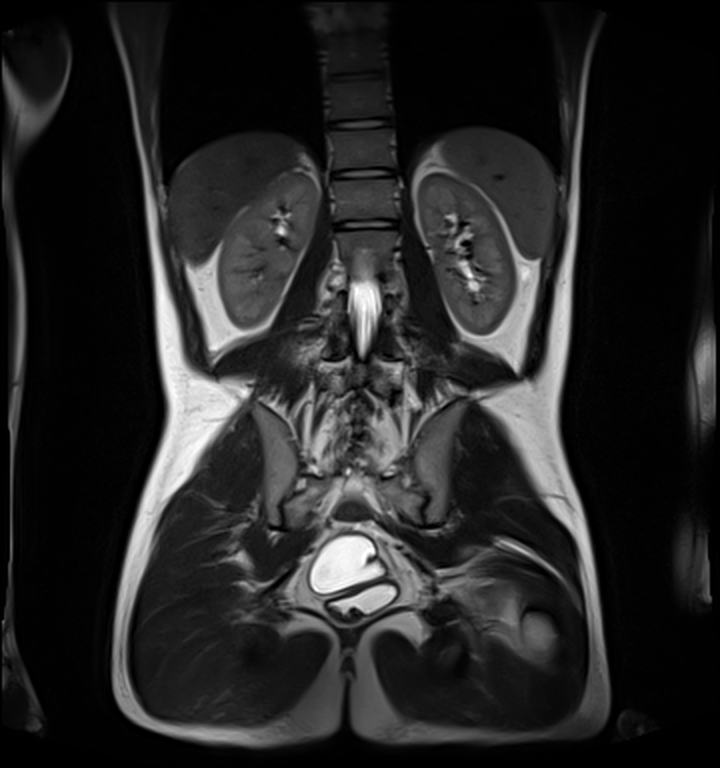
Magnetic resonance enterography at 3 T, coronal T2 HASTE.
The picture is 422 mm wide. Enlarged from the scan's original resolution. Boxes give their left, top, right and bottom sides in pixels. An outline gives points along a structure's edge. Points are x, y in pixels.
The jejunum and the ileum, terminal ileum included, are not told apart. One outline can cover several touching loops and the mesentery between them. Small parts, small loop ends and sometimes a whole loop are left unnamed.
Seen on this image: the rectum.
{"rectum": "box left=306, top=532, right=401, bottom=623"}